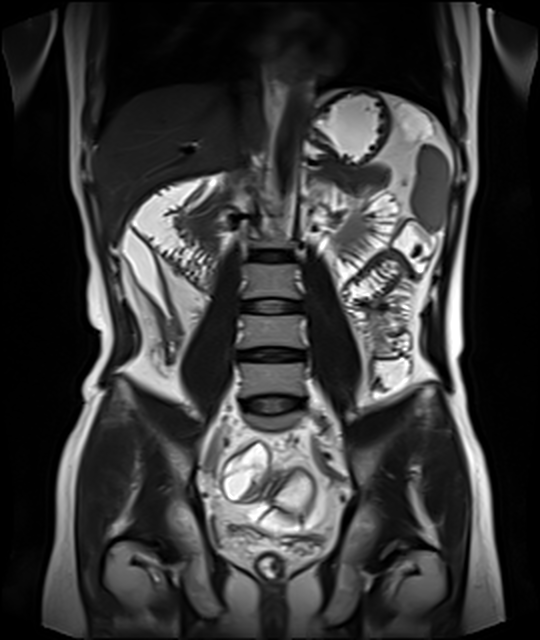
Coronal T2-weighted MRI of the abdomen and pelvis (MR enterography).
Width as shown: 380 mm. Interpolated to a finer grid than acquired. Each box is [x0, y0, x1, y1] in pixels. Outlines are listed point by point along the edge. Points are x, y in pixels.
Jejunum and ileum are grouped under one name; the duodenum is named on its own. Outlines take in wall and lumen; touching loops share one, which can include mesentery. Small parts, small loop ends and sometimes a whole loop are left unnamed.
This slice shows the stomach on the patient's left, the duodenum on the patient's right, the small bowel on the patient's left, the cecum on the patient's right, the ascending colon on the patient's right, the descending colon on the patient's left, the sigmoid colon and the rectum.
Stomach: box [308, 90, 391, 165].
The duodenum is seen at outline 190,178 205,180 207,187 185,208 181,223 206,248 217,252 219,258 211,287 205,293 181,275 176,275 130,225 130,218 146,198 168,184.
Small bowel: box [334, 192, 413, 339].
The cecum is seen at box [164, 336, 181, 365].
Ascending colon: outline 128,226 159,256 173,307 185,326 183,335 160,333 160,326 152,315 152,304 136,285 120,251 122,234.
Descending colon, 3 separate parts: box [366, 328, 413, 397]; outline 406,218 415,218 424,230 437,236 435,253 417,281 412,281 404,260 390,249 398,226; box [400, 112, 433, 141].
Sigmoid colon: box [220, 440, 317, 537].
Rectum: box [254, 552, 283, 581].